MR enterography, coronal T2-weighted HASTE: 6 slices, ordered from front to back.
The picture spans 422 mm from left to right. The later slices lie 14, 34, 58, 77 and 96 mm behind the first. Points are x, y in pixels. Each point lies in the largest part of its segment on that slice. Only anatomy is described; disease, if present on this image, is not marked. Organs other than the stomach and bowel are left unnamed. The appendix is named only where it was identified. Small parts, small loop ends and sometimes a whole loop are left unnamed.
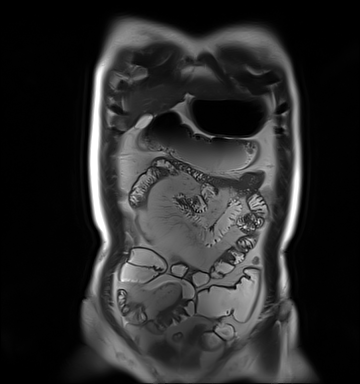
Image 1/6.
Stomach (246, 116), small intestine (jejunum and ileum) (123, 278), transverse colon (166, 132), descending colon (254, 274), sigmoid colon (215, 302).
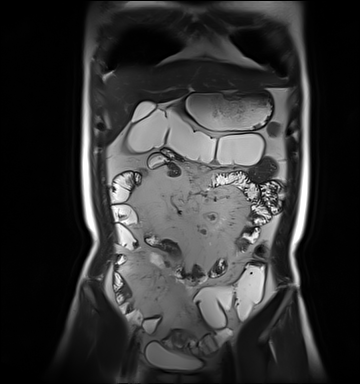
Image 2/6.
Stomach (251, 109), small intestine (jejunum and ileum) (222, 181), transverse colon (160, 128), descending colon (253, 277), sigmoid colon (213, 302).
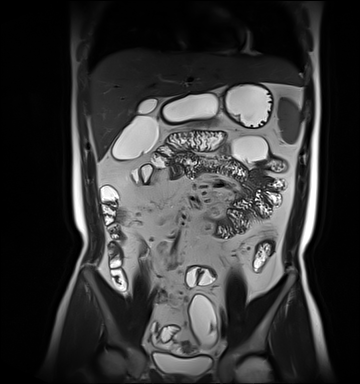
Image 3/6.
Stomach (250, 105), small intestine (jejunum and ileum) (273, 197), ascending colon (122, 150), transverse colon (143, 131), descending colon (266, 248), sigmoid colon (203, 322).
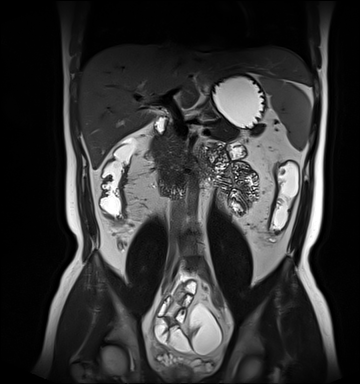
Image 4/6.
Stomach (239, 98), duodenum (206, 155), small intestine (jejunum and ileum) (235, 151), appendix (121, 245), cecum (118, 220), ascending colon (114, 173), descending colon (286, 174), sigmoid colon (205, 335).
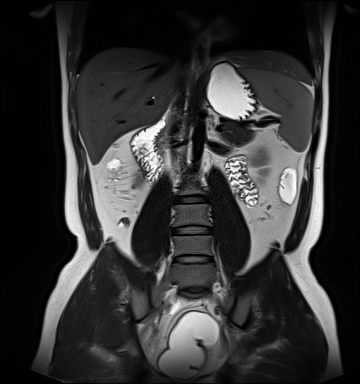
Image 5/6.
Stomach (228, 93), duodenum (143, 144), small intestine (jejunum and ileum) (233, 169), appendix (125, 221), ascending colon (112, 166), descending colon (288, 188), sigmoid colon (201, 326), rectum (183, 358).
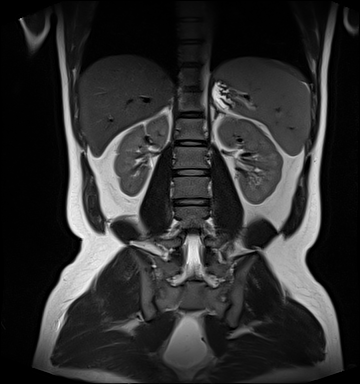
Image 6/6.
Stomach (218, 91), sigmoid colon (193, 324), rectum (184, 350).
Course from stomach to rectum: stomach (images 1, 2, 3, 4, 5 and 6); duodenum (images 4 and 5); small intestine (jejunum and ileum) (images 1, 2, 3, 4 and 5); appendix (images 4 and 5); cecum (image 4); ascending colon (images 3, 4 and 5); transverse colon (images 1, 2 and 3); descending colon (images 1, 2, 3, 4 and 5); sigmoid colon (images 1, 2, 3, 4, 5 and 6); rectum (images 5 and 6).